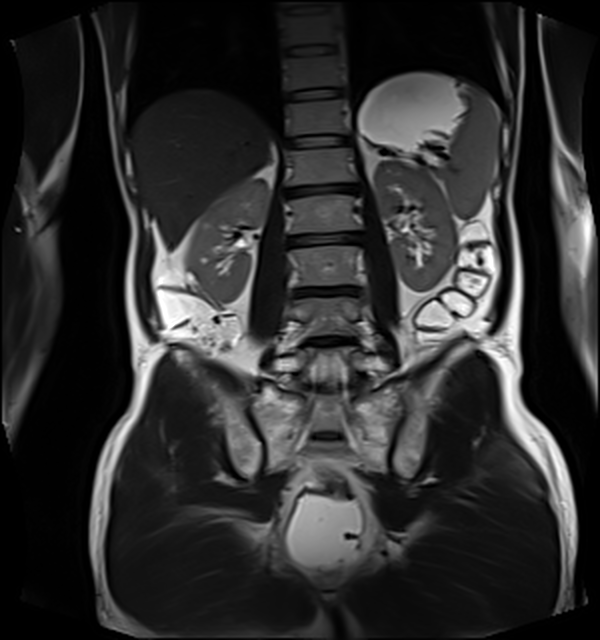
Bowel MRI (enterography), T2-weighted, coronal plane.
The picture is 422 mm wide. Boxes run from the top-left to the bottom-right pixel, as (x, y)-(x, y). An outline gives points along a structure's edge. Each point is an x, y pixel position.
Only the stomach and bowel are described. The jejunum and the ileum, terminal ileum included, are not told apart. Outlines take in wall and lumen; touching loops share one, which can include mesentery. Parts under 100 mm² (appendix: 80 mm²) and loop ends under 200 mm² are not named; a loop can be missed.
This slice shows the stomach on the left side, the cecum on the right side, the ascending colon on the right side, the descending colon on the left side, the sigmoid colon and the rectum.
The stomach occupies box (354, 70)-(469, 155).
The cecum occupies box (164, 314)-(245, 353).
The ascending colon occupies outline (172, 266) (187, 268) (220, 306) (229, 308) (233, 313) (206, 315) (189, 321) (170, 321) (162, 327) (154, 297) (154, 282) (166, 268).
Descending colon: outline (476, 216) (483, 216) (489, 222) (497, 262) (495, 273) (477, 311) (460, 321) (445, 341) (424, 347) (416, 343) (412, 335) (412, 314) (424, 300) (450, 285) (456, 267) (456, 226) (460, 220) (471, 220).
The sigmoid colon is seen at box (320, 470)-(351, 495).
The rectum occupies box (282, 486)-(365, 575).